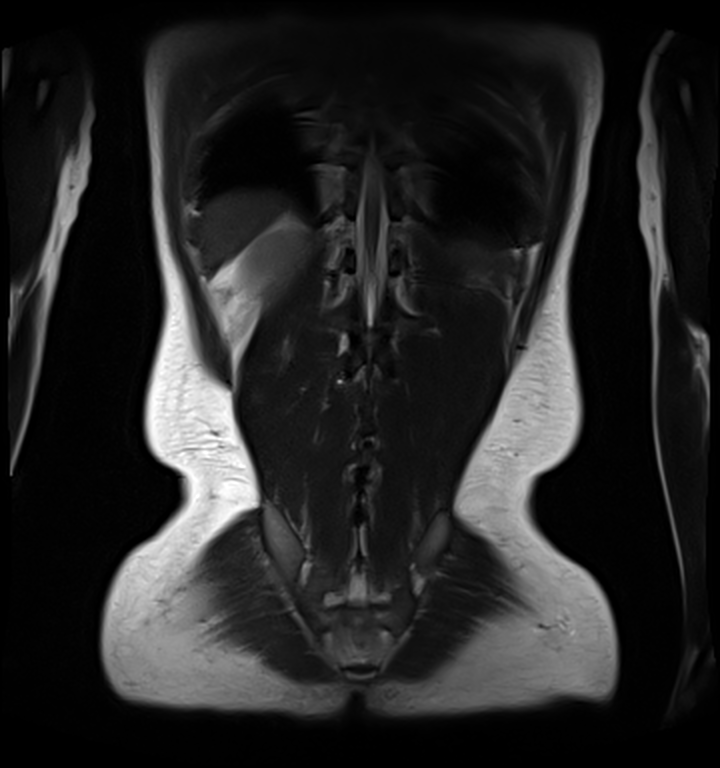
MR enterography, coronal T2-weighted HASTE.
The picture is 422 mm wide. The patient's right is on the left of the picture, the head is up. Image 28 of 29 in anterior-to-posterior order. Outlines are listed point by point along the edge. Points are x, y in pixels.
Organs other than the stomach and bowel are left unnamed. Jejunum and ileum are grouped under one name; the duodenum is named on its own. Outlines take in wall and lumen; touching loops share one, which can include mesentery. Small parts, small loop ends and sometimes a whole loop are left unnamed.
This image shows no part of the stomach, small intestine, colon or rectum.